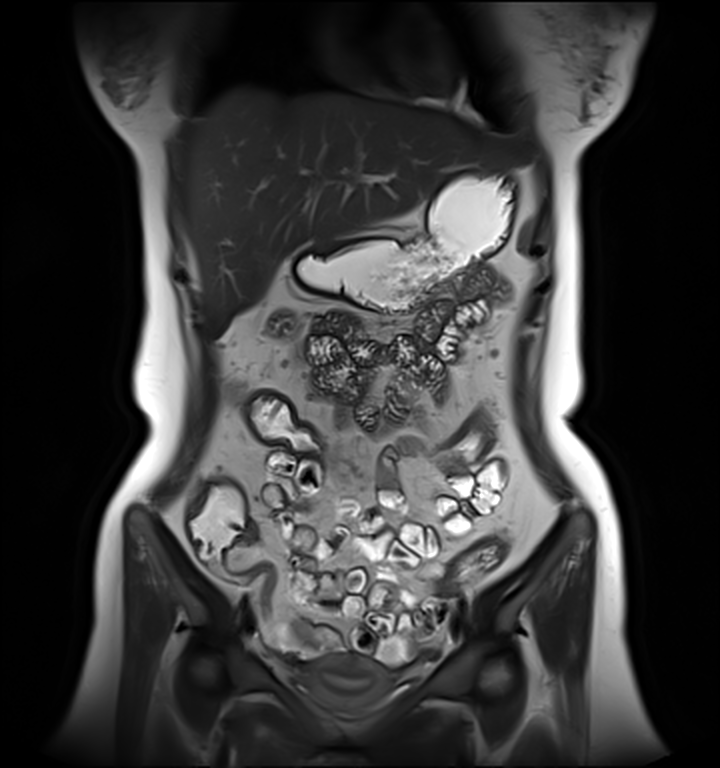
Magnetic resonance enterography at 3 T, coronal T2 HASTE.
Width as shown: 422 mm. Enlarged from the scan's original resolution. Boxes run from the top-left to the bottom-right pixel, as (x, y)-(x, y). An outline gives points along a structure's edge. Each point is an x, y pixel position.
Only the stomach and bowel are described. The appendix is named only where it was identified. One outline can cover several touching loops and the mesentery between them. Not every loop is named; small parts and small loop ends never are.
The stomach lies at outline (456, 170) (509, 172) (517, 184) (515, 223) (503, 249) (450, 277) (427, 305) (416, 307) (407, 315) (376, 315) (323, 295) (304, 293) (294, 285) (290, 260) (298, 252) (317, 250) (325, 254) (340, 242) (358, 236) (411, 238) (423, 230) (424, 210) (432, 188).
The jejunum/ileum appears in 5 parts: outline (402, 434) (417, 434) (423, 442) (417, 455) (395, 462) (407, 513) (386, 511) (381, 517) (392, 530) (401, 530) (406, 520) (431, 524) (441, 542) (437, 559) (443, 564) (443, 575) (435, 583) (400, 575) (395, 587) (407, 588) (418, 604) (433, 594) (442, 600) (457, 596) (459, 605) (431, 639) (413, 650) (413, 661) (405, 669) (388, 669) (348, 645) (346, 636) (359, 621) (310, 613) (299, 603) (292, 603) (286, 589) (292, 558) (286, 551) (284, 536) (270, 521) (270, 508) (258, 499) (258, 490) (272, 475) (262, 469) (262, 456) (268, 450) (285, 448) (290, 454) (321, 460) (325, 464) (325, 485) (307, 498) (309, 511) (305, 521) (313, 524) (323, 538) (336, 521) (334, 506) (340, 498) (355, 498) (364, 510) (378, 503) (372, 481) (374, 462) (382, 448), minus the area inside outline (348, 540) (355, 542) (361, 557) (368, 564) (379, 564) (375, 570) (375, 577) (369, 583) (368, 568) (365, 565) (316, 571) (316, 564) (329, 562); box (264, 308)-(295, 337); box (290, 616)-(345, 651); outline (488, 262) (509, 280) (513, 299) (490, 313) (477, 329) (463, 330) (463, 357) (457, 363) (445, 364) (445, 403) (440, 405) (428, 388) (422, 387) (409, 402) (407, 419) (381, 439) (370, 439) (351, 415) (343, 429) (336, 429) (334, 404) (308, 397) (312, 386) (304, 367) (304, 342) (310, 335) (312, 316) (326, 310) (349, 310) (378, 344) (389, 344) (396, 334) (416, 335) (416, 316) (436, 301) (434, 296) (450, 278) (474, 264) (483, 268), minus the area inside outline (390, 362) (399, 364) (397, 375) (383, 390) (385, 399) (378, 407) (366, 401) (366, 384) (372, 370); box (428, 456)-(509, 537).
The appendix is seen at outline (256, 560) (271, 560) (277, 572) (271, 592) (271, 609) (265, 619) (262, 617) (265, 573) (260, 573) (249, 585) (234, 585) (222, 579) (230, 572) (249, 570).
Cecum: outline (182, 526) (247, 526) (239, 534) (233, 549) (227, 552) (227, 575) (218, 579) (196, 559) (186, 543).
The ascending colon is seen at box (180, 476)-(255, 527).
The transverse colon appears in 2 parts: box (240, 388)-(325, 459); outline (478, 406) (487, 410) (495, 424) (497, 441) (493, 449) (473, 465) (434, 461) (432, 452).
The sigmoid colon is seen at outline (486, 534) (503, 534) (509, 542) (509, 551) (501, 565) (490, 571) (487, 577) (480, 575) (469, 587) (450, 595) (449, 599) (436, 597) (434, 584) (444, 575) (446, 562).